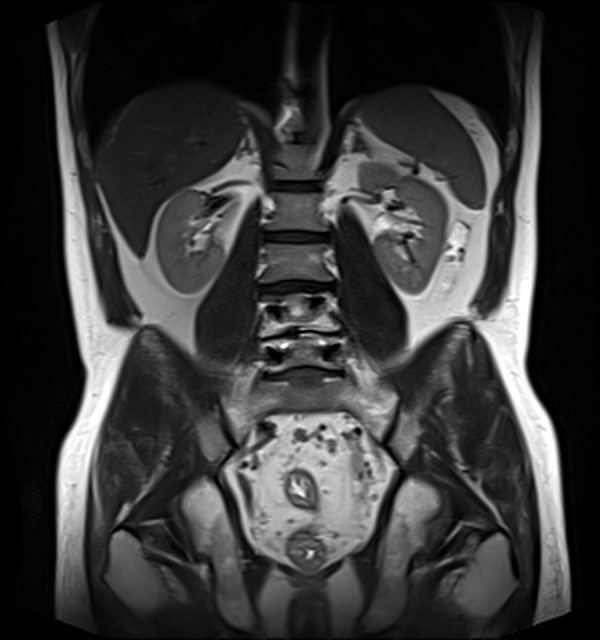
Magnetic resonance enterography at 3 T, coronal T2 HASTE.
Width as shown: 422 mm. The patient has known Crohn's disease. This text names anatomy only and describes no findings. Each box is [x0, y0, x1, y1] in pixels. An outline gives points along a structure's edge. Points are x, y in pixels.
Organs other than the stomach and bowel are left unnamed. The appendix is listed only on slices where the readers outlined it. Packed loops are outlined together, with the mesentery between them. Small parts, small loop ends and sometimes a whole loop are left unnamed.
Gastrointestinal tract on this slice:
- Descending colon: box [444, 220, 469, 263]
- Sigmoid colon: box [284, 468, 317, 501]
- Rectum: box [284, 524, 327, 571]; outline 314,498 317,498 317,507 319,508 317,511 306,511 305,509 298,509 297,507 294,507 290,503 290,502 307,502 308,500 313,500